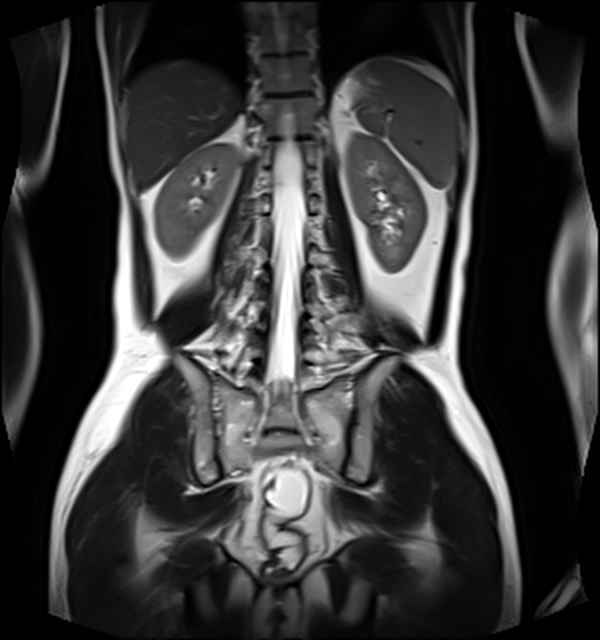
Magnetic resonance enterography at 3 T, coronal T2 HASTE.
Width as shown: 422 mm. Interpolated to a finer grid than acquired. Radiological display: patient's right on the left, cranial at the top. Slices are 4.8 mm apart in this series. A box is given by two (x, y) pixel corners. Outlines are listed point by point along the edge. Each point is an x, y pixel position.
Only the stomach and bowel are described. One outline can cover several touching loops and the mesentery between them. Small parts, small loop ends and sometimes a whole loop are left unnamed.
{"stomach": "box (332, 64)-(363, 113)", "rectum": "box (258, 464)-(313, 579)"}